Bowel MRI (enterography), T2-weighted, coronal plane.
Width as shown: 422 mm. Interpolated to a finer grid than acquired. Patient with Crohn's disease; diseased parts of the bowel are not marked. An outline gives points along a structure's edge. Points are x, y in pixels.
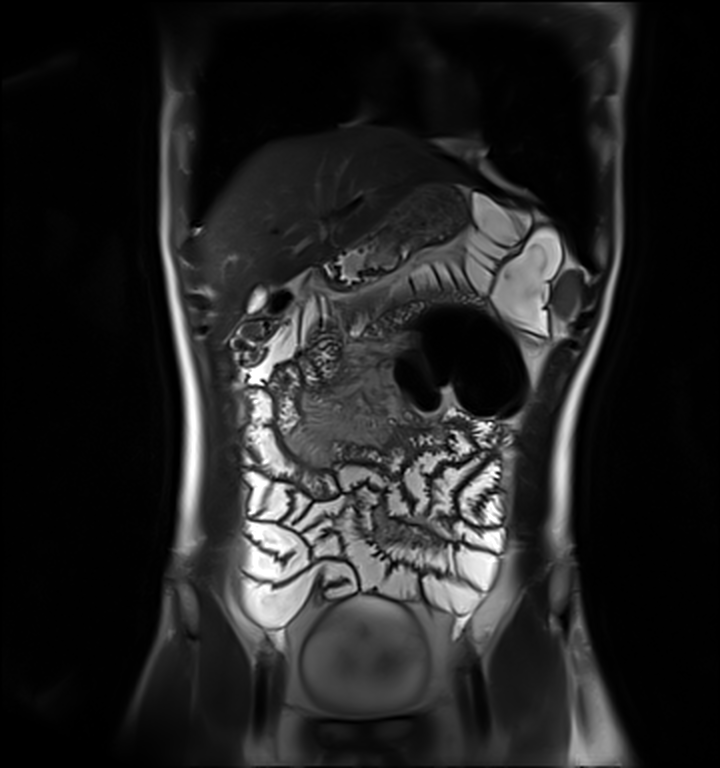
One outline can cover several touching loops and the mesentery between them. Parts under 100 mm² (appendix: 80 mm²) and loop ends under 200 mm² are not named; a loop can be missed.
The stomach lies at outline 426,182 453,184 465,192 465,209 473,223 449,243 422,249 393,273 371,283 349,291 330,287 318,266.
The jejunum/ileum lies in 2 separate regions: outline 332,302 343,314 351,338 343,346 351,379 329,390 329,397 339,404 337,409 310,409 303,427 287,438 289,449 306,466 325,468 330,463 334,440 373,444 382,435 386,420 400,413 404,400 424,412 433,412 444,404 459,404 472,420 501,422 515,432 515,445 505,454 503,466 503,487 509,498 505,518 509,537 501,556 501,571 493,589 465,623 421,601 398,603 358,593 339,601 324,601 319,595 312,595 285,629 264,631 236,603 234,582 240,571 244,542 238,469 242,410 236,401 234,372 237,381 246,386 265,384 278,366 293,360 306,347 310,332 330,317, minus the area inside outline 406,514 429,516 431,518 431,523 416,523 415,521 406,521 404,519; outline 446,290 469,290 479,294 485,298 487,309 480,311 465,301 446,301 437,305 426,303 413,320 417,331 411,338 411,347 398,355 393,365 382,357 383,345 356,341 366,333 370,320 393,310 402,298 433,298.
The ascending colon lies at outline 280,288 291,290 297,301 281,311 269,315 262,313 268,294.
The transverse colon lies in 2 separate regions: outline 308,292 327,296 329,317 309,332 305,347 293,359 278,365 265,383 246,385 238,381 226,347 238,322 260,310 266,316 281,312; outline 470,190 497,200 504,208 527,210 537,224 531,228 523,247 499,266 489,293 480,295 469,289 446,289 433,297 400,297 393,309 369,320 361,337 352,339 348,335 344,314 336,305 338,298 363,296 398,276 405,276 420,262 459,262 462,259 464,246 476,233 466,209 466,196.
The descending colon occupies outline 538,224 551,224 559,232 565,261 551,282 551,339 534,347 496,317 488,294 500,266 524,247.
Sigmoid colon: outline 440,304 471,304 515,332 529,378 527,397 515,415 499,421 476,421 460,405 447,381 437,407 424,411 396,385 392,377 396,358 410,351 422,312.